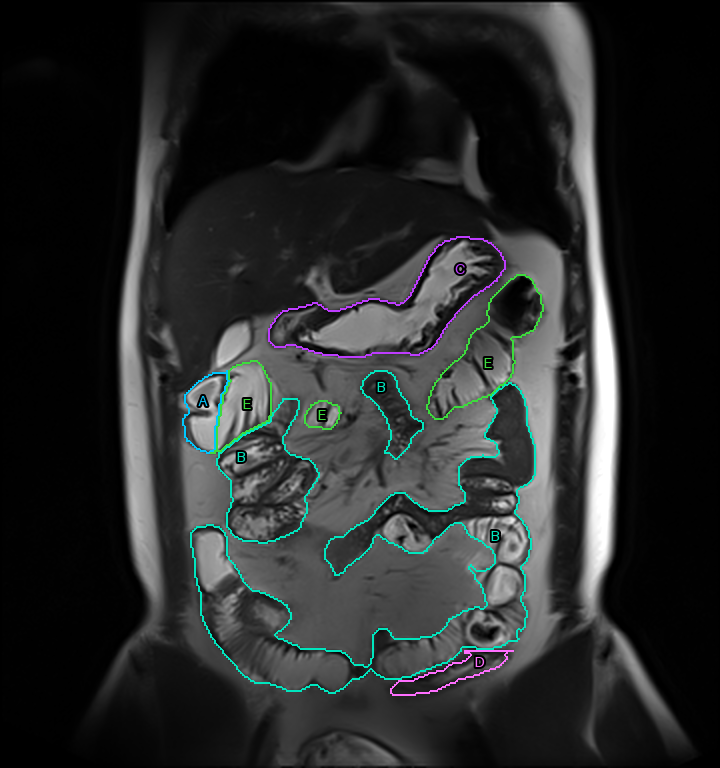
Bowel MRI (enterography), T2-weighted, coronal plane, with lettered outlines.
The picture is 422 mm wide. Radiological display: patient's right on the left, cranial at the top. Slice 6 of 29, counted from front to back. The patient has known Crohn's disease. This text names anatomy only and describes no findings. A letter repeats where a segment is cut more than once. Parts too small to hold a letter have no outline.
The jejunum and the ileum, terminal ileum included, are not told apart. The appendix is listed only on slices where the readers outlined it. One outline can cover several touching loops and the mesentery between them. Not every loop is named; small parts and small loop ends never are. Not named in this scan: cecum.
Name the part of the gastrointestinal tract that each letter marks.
A: ascending colon
B: small bowel
C: stomach
D: sigmoid colon
E: transverse colon